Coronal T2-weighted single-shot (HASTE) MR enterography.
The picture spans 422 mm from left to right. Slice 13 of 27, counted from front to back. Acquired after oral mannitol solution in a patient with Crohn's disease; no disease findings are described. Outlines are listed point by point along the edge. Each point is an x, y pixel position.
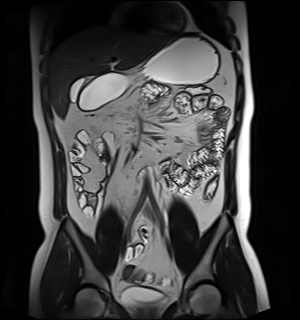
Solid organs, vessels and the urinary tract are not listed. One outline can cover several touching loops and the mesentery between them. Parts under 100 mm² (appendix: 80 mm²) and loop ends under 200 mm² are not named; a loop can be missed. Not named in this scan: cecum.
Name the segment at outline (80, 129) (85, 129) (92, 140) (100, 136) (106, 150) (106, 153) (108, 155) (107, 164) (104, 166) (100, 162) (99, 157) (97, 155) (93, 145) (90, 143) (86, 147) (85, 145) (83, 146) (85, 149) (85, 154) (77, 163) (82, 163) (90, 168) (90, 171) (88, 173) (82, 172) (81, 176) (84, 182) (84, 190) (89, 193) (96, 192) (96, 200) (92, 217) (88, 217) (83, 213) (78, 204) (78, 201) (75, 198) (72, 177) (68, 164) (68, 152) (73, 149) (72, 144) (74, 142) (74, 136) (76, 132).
Small intestine.
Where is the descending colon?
Outline (217, 174) (218, 174) (218, 184) (215, 193) (209, 202) (205, 202) (203, 200) (203, 191) (205, 189) (205, 186) (207, 182).
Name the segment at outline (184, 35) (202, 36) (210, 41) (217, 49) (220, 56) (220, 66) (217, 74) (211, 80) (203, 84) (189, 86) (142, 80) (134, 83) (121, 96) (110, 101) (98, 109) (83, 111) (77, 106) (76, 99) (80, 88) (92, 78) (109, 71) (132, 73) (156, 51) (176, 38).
Stomach.
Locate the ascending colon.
Outline (104, 131) (111, 131) (113, 133) (114, 144) (119, 147) (119, 151) (113, 172) (109, 177) (109, 180) (105, 185) (103, 183) (99, 185) (98, 182) (102, 180) (105, 176) (109, 156) (101, 138) (101, 135).
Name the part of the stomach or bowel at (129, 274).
Sigmoid colon.
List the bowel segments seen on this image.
Seen on this image: the stomach on both sides, the small intestine on both sides, the ascending colon on the right side, the transverse colon on the left side, the descending colon on the left side and the sigmoid colon on both sides.